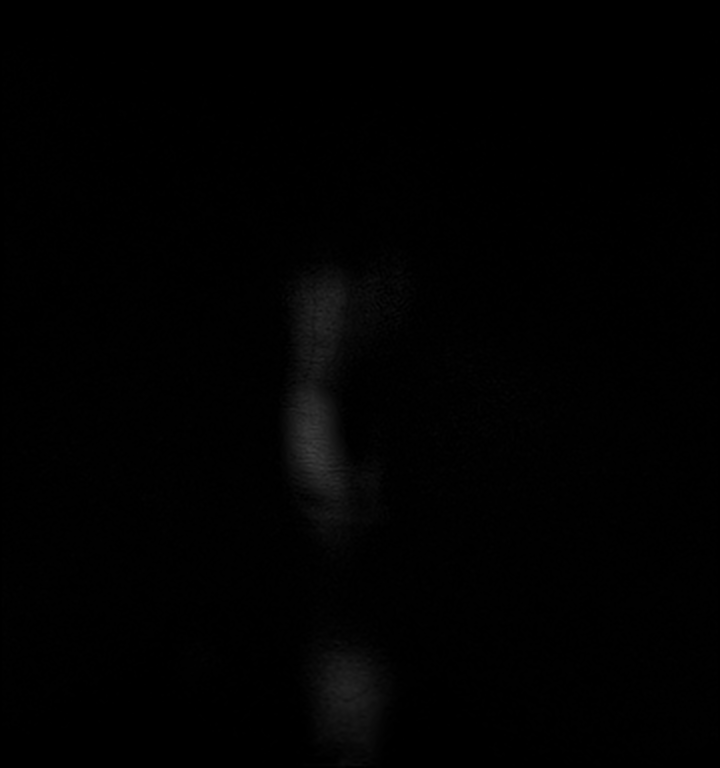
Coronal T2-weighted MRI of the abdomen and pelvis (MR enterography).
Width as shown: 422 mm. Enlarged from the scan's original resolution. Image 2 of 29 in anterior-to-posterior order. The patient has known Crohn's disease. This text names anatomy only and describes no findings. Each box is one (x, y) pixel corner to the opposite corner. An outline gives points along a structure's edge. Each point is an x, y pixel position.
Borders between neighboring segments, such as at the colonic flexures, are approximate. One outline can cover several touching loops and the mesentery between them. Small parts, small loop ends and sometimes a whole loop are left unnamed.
None of the segments from stomach to rectum is seen here.